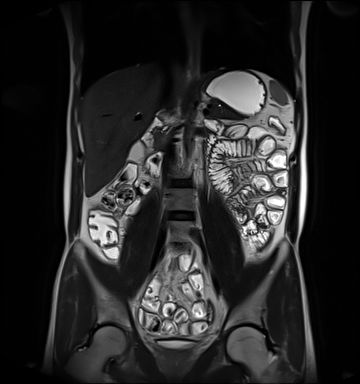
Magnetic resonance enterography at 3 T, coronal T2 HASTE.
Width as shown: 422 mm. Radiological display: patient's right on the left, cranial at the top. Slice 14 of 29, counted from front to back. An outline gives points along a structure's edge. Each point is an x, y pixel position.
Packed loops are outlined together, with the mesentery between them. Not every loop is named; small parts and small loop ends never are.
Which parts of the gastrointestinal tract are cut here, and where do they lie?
Stomach: outline 233,69 251,71 265,85 266,101 264,107 253,116 245,117 236,113 219,100 208,96 204,91 205,86 213,77.
The duodenum appears in 2 parts: outline 154,116 159,117 166,127 166,129 163,131 157,130 153,133 154,147 163,154 162,174 158,178 150,176 143,168 145,147 140,140 140,137 148,128; outline 204,118 215,118 223,122 225,125 224,137 213,145 209,158 207,159 205,155 205,140 209,135 210,131 203,124.
The small intestine (jejunum and ileum) lies in 3 separate regions: outline 137,179 148,180 151,184 151,189 141,197 134,214 118,219 111,211 100,205 101,198 105,192 114,192 122,186 131,186; outline 183,253 191,255 203,275 202,298 205,303 205,320 209,326 207,330 199,335 172,335 150,332 144,329 138,322 137,311 145,288 156,273 160,273 162,277 162,286 158,295 159,299 163,302 170,293 176,299 177,303 191,313 192,302 179,288 181,282 188,274 178,268 176,261 176,258; outline 225,124 245,124 247,126 247,130 244,133 245,137 253,142 257,142 267,135 270,135 274,138 276,146 284,149 286,152 288,192 283,214 278,224 269,227 268,237 256,249 241,237 240,226 228,209 224,197 211,185 208,176 206,159 210,158 214,145 225,137, minus the area inside outline 242,158 251,158 250,158 249,159 248,159 247,160 243,160 242,161 240,161 239,162 238,162 237,163 236,163 235,164 232,164 231,163 232,162 232,160 238,160 239,159 241,159 and outline 262,196 266,196 264,198 263,198 261,200 260,200 259,201 258,201 257,202 256,202 255,203 254,203 253,202 254,201 254,200 256,198 258,198 259,197 261,197.
The ascending colon lies in 2 separate regions: outline 95,205 99,205 105,210 111,212 118,223 117,246 119,253 115,259 107,258 89,236 87,215 88,210; outline 128,161 132,161 137,165 138,174 136,179 132,183 121,182 116,188 108,188 108,185 114,180.
The transverse colon lies in 2 separate regions: outline 253,125 263,127 267,131 266,135 257,141 247,138 246,135 248,128; outline 271,115 276,116 284,125 287,130 286,134 279,134 275,128 268,124 268,118.
The descending colon is seen at outline 270,227 274,228 274,229 275,230 275,233 274,234 271,241 267,245 265,246 265,247 262,250 262,251 261,251 260,252 257,252 255,250 256,250 259,247 260,245 263,244 269,237 269,236 270,235 269,233 271,230 271,228.
The sigmoid colon lies at outline 208,299 214,306 214,320 211,324 208,324 206,320 206,306.